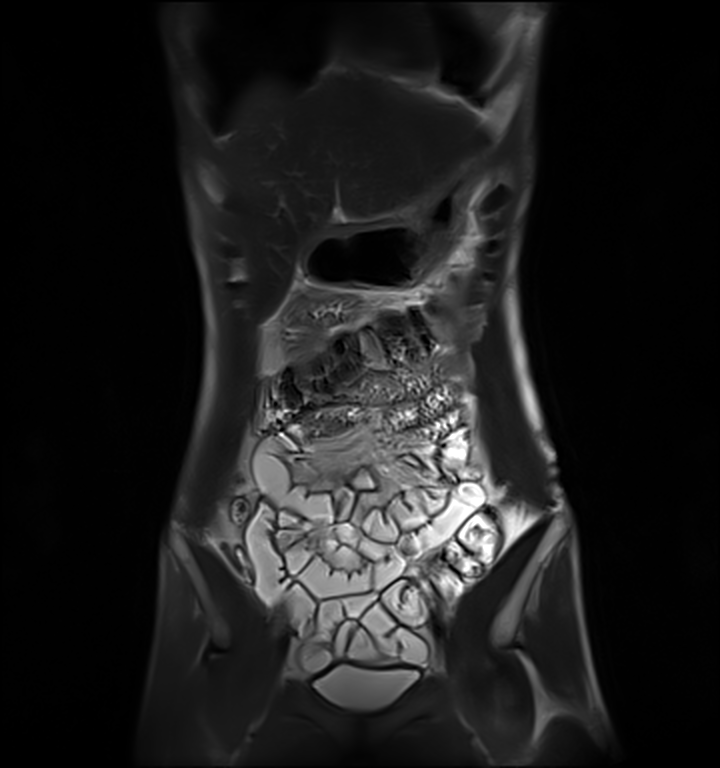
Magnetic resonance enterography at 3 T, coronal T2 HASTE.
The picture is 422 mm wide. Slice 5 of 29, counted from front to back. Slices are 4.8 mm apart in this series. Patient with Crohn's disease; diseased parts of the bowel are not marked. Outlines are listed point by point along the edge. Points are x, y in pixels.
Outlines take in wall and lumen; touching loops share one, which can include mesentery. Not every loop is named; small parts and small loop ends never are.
The stomach lies in 2 separate regions: outline 370,226 407,228 425,240 423,253 415,264 421,270 417,285 403,289 338,287 306,275 306,258 320,240 338,230 355,232; outline 446,198 451,198 455,213 451,225 445,231 436,233 432,231 430,216 434,208.
The small intestine (jejunum and ileum) lies in 2 separate regions: outline 436,354 453,356 459,362 459,373 453,379 463,390 463,415 471,442 469,463 481,470 487,501 470,513 439,549 412,561 405,575 388,583 377,596 381,607 404,630 427,640 429,661 423,667 399,659 375,663 334,661 319,673 306,673 298,665 300,642 284,610 266,607 230,557 242,541 242,524 258,495 250,471 250,448 256,440 290,420 299,420 310,410 341,398 348,384 364,370 389,370 398,364 411,364 416,372 427,372, excluding the area inside outline 370,404 383,404 381,429 384,434 403,436 389,445 393,450 393,465 402,472 409,472 409,477 385,501 380,499 377,467 360,465 341,483 330,485 306,457 316,440 343,434 361,422; outline 298,294 311,294 316,298 355,294 363,300 363,309 351,321 310,331 301,345 290,351 282,343 280,322.
The transverse colon lies at outline 430,296 443,296 449,306 451,341 438,343 429,355 417,361 398,363 389,369 364,369 331,403 314,407 303,417 290,419 261,437 252,433 252,414 262,380 290,364 309,364 330,349 340,332 357,330 373,322 384,310 423,306.
Descending colon: outline 482,504 497,508 505,526 503,551 489,563 476,561 456,537 458,528.
The sigmoid colon is seen at outline 454,538 476,562 483,564 483,573 468,581 457,599 442,603 425,627 402,627 382,607 380,592 400,576 417,576 420,568.